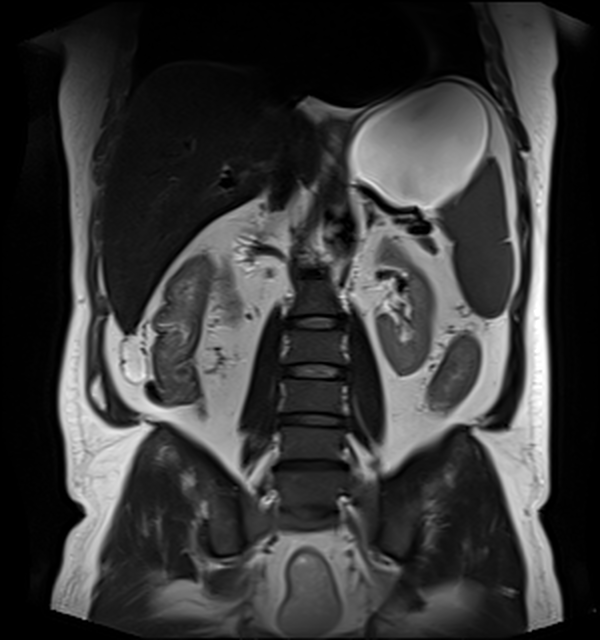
Coronal T2-weighted MRI of the abdomen and pelvis (MR enterography).
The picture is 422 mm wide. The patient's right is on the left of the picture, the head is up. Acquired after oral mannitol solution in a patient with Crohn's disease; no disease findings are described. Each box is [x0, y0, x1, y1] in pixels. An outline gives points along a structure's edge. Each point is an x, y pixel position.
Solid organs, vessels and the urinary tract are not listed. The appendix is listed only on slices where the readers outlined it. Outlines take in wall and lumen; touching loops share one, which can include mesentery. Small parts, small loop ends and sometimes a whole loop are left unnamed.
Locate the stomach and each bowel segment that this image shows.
Seen on this image: the stomach to the left of the midline, the duodenum to the right of the midline, the small intestine to the right of the midline, the cecum to the right of the midline, the ascending colon to the right of the midline, the descending colon to the left of the midline and the rectum.
The stomach occupies box [346, 80, 491, 211].
The duodenum lies at box [232, 234, 255, 271].
Small intestine, 2 separate parts: box [120, 322, 149, 385]; outline 180,364 197,366 199,383 207,392 207,397 203,400 203,407 207,410 205,419 192,413 194,394 190,389 190,382 174,375 174,368.
Cecum: outline 168,352 189,354 195,360 195,363 180,363 173,368 176,378 189,382 193,403 187,407 148,407 142,401 142,386 147,386 152,379 150,360.
The ascending colon occupies box [150, 250, 211, 359].
Descending colon: box [424, 330, 483, 413].
The rectum is seen at box [278, 548, 339, 639].